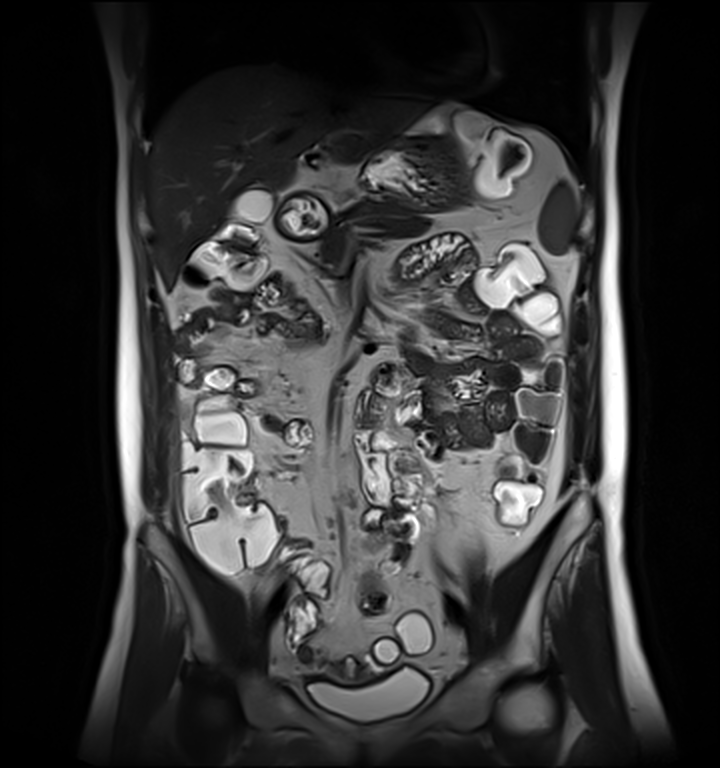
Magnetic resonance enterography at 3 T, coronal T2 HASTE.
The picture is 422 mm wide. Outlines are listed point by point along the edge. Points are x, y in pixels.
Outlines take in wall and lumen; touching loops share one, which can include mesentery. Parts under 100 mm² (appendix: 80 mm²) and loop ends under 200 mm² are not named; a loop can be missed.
This slice shows the stomach on both sides of the midline, the duodenum, the small intestine on both sides of the midline, the cecum to the right of the midline, the ascending colon to the right of the midline, the transverse colon on both sides of the midline, the descending colon to the left of the midline and the sigmoid colon.
The stomach appears in 2 parts: outline (296, 190) (317, 194) (331, 210) (329, 227) (321, 237) (309, 243) (288, 241) (272, 227) (276, 206) (284, 196); outline (428, 114) (453, 122) (453, 135) (463, 146) (475, 192) (475, 201) (469, 205) (441, 213) (424, 211) (393, 193) (370, 193) (358, 183) (358, 172) (372, 152) (417, 134) (418, 122).
The duodenum occupies outline (452, 230) (463, 232) (467, 241) (454, 247) (449, 255) (412, 281) (399, 295) (390, 295) (386, 291) (392, 264) (400, 250) (416, 240).
Small intestine, 6 separate parts: outline (274, 272) (289, 280) (295, 293) (323, 318) (327, 339) (294, 347) (275, 333) (256, 335) (253, 325) (228, 325) (211, 338) (211, 351) (203, 361) (231, 364) (242, 376) (257, 380) (257, 395) (249, 399) (227, 391) (198, 395) (195, 389) (182, 385) (174, 363) (174, 332) (182, 312) (209, 306) (212, 300) (208, 294) (216, 286) (245, 294); outline (254, 474) (257, 474) (259, 478) (259, 485) (257, 486) (257, 495) (259, 497) (254, 497) (247, 501) (238, 501) (234, 497) (234, 490) (240, 486) (245, 486); outline (264, 414) (277, 416) (280, 420) (309, 420) (313, 426) (311, 447) (299, 457) (290, 457) (290, 450) (280, 436) (262, 427) (260, 418); outline (284, 536) (309, 540) (311, 553) (325, 560) (333, 570) (331, 593) (319, 602) (321, 625) (309, 638) (309, 645) (322, 658) (339, 660) (348, 654) (359, 656) (376, 638) (391, 636) (401, 652) (393, 665) (379, 673) (344, 679) (327, 667) (300, 663) (286, 649) (286, 608) (300, 593) (300, 586) (276, 557) (276, 548); outline (468, 238) (481, 262) (473, 274) (475, 297) (490, 310) (509, 310) (526, 330) (545, 340) (547, 355) (519, 374) (519, 385) (513, 392) (517, 421) (507, 434) (503, 451) (496, 447) (456, 451) (447, 456) (443, 485) (433, 500) (435, 521) (423, 530) (405, 567) (399, 573) (388, 573) (382, 569) (390, 551) (388, 538) (360, 527) (366, 500) (360, 489) (360, 462) (352, 445) (356, 431) (354, 406) (378, 364) (402, 363) (400, 336) (408, 328) (415, 332) (417, 347) (430, 354) (465, 354) (482, 349) (473, 343) (452, 345) (438, 339) (422, 323) (422, 312) (434, 304) (458, 318) (478, 319) (468, 315) (456, 301) (454, 290) (440, 285) (432, 273) (438, 262) (454, 248) (463, 246), minus the area inside outline (388, 412) (391, 412) (391, 419) (394, 424) (409, 428) (413, 432) (413, 445) (411, 447) (400, 445) (396, 438) (384, 427) (384, 420); outline (370, 574) (377, 576) (389, 596) (387, 611) (375, 617) (366, 617) (358, 609) (360, 584).
Cecum: outline (228, 498) (238, 502) (265, 500) (279, 516) (281, 528) (281, 541) (265, 565) (244, 569) (231, 577) (204, 563) (186, 531) (186, 526) (219, 512).
The ascending colon lies at outline (212, 392) (227, 392) (245, 400) (255, 473) (229, 494) (231, 497) (219, 511) (186, 525) (178, 495) (180, 434) (194, 398).
The transverse colon lies in 2 separate regions: outline (228, 222) (245, 222) (259, 232) (259, 249) (269, 258) (267, 275) (245, 293) (232, 291) (223, 283) (207, 287) (188, 285) (182, 279) (182, 270) (190, 252); outline (492, 126) (503, 126) (521, 134) (531, 142) (535, 152) (531, 169) (515, 184) (513, 193) (499, 201) (478, 197) (472, 183) (472, 166) (480, 151) (480, 136).
The descending colon appears in 2 parts: outline (508, 242) (527, 242) (549, 272) (563, 312) (563, 331) (553, 343) (522, 323) (511, 309) (492, 309) (474, 293) (476, 270) (495, 262) (496, 248); outline (548, 354) (557, 354) (561, 360) (561, 407) (549, 451) (541, 463) (533, 466) (543, 476) (545, 493) (527, 527) (504, 527) (494, 517) (494, 486) (502, 481) (498, 462) (504, 455) (510, 430) (524, 417) (520, 405) (522, 374).
The sigmoid colon lies at outline (406, 610) (421, 610) (433, 622) (435, 645) (425, 655) (406, 657) (396, 641) (392, 626).